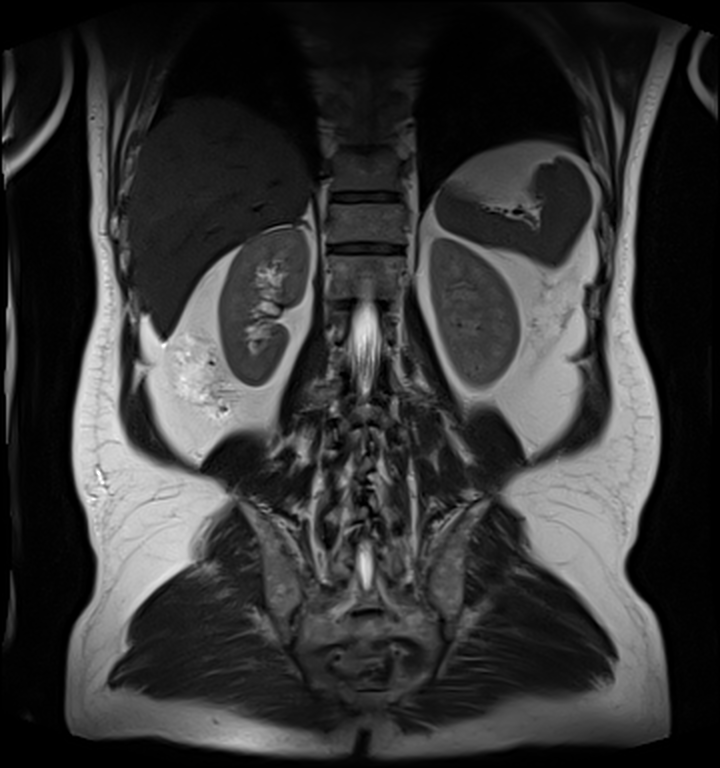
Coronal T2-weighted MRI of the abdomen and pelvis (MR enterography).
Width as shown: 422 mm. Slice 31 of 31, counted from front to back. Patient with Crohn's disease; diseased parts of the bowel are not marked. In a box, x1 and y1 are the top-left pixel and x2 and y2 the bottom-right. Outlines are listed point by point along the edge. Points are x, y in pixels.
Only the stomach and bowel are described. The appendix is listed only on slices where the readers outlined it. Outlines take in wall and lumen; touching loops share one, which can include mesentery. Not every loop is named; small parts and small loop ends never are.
{"ascending colon": "box x1=168 y1=326 x2=237 y2=419", "descending colon": "box x1=530 y1=276 x2=577 y2=349"}